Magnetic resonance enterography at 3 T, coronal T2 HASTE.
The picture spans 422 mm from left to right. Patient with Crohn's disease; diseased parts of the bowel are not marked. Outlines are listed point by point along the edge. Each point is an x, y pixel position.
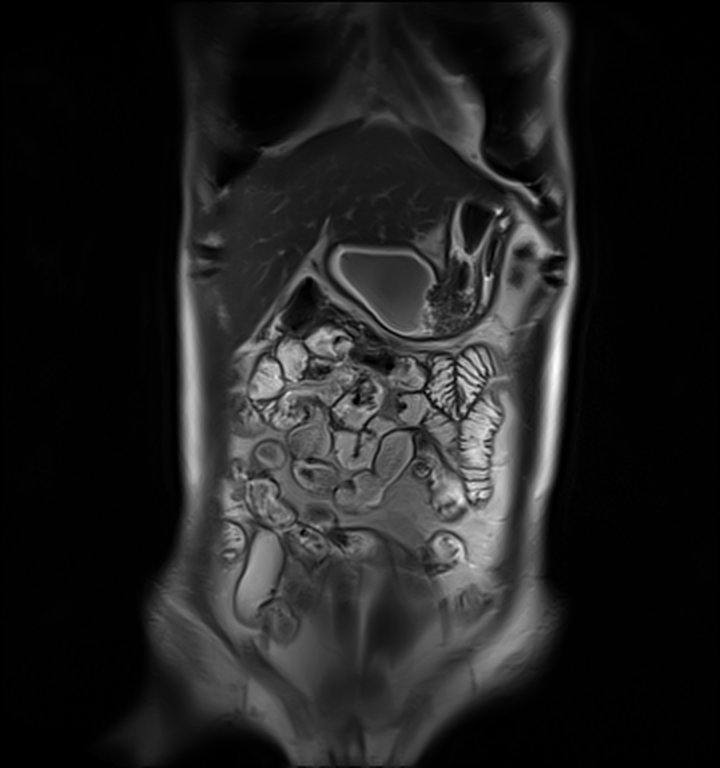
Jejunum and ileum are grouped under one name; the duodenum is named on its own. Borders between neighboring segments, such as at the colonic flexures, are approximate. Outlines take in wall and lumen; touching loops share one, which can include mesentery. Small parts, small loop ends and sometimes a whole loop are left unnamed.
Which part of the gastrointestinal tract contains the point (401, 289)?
Stomach.
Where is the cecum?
Outline 224,520 237,522 247,536 243,557 231,565 222,565 216,551 218,528.
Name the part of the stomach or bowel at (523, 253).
Transverse colon.
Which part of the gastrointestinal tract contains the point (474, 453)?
Small intestine.
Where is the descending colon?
Outline 470,586 489,590 493,596 491,605 475,617 458,613 462,611 458,608 468,603 458,601 458,596.
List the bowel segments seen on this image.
The slice passes through the stomach, the small intestine on both sides of the midline, the cecum to the right of the midline, the transverse colon on both sides of the midline and the descending colon to the left of the midline.